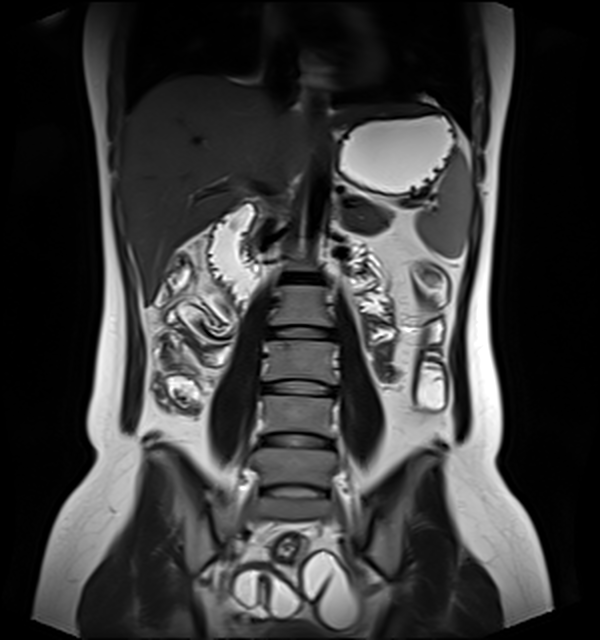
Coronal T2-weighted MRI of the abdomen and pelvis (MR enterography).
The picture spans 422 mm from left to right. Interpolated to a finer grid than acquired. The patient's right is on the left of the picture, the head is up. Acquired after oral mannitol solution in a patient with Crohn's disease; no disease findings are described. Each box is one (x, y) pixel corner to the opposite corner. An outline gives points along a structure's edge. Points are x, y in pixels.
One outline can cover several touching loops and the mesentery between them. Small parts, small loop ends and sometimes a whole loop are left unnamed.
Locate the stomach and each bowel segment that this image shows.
Stomach: box (334, 112) to (455, 197).
The duodenum is seen at box (206, 200) to (263, 317).
The jejunum/ileum appears in 5 parts: box (156, 296) to (235, 367); outline 174,376 187,376 201,386 203,407 195,417 188,417 188,406 178,403 170,395 168,380; outline 236,540 239,540 239,555 237,559 231,560 231,565 223,574 221,593 212,593 207,585 198,581 198,574 210,562 225,556; box (230, 558) to (301, 617); outline 352,244 367,246 379,258 383,281 393,298 397,327 401,328 412,318 419,326 415,333 400,331 397,334 391,363 399,370 401,377 393,383 386,383 378,377 374,354 366,345 362,316 348,281 346,267 352,255.
The ascending colon appears in 2 parts: outline 154,346 169,352 176,368 187,366 188,362 197,364 199,368 197,381 201,385 187,375 174,375 167,380 169,395 189,410 187,419 183,421 166,419 152,403 150,386 154,381; box (152, 292) to (169, 307).
The transverse colon occupies outline 180,254 191,260 193,277 183,291 170,297 160,291 160,286.
The descending colon is seen at box (410, 260) to (451, 413).
The sigmoid colon lies at outline 284,532 297,532 309,538 312,554 316,550 329,550 341,560 359,598 359,615 349,625 334,627 312,611 302,591 301,563 282,565 270,557 270,546.